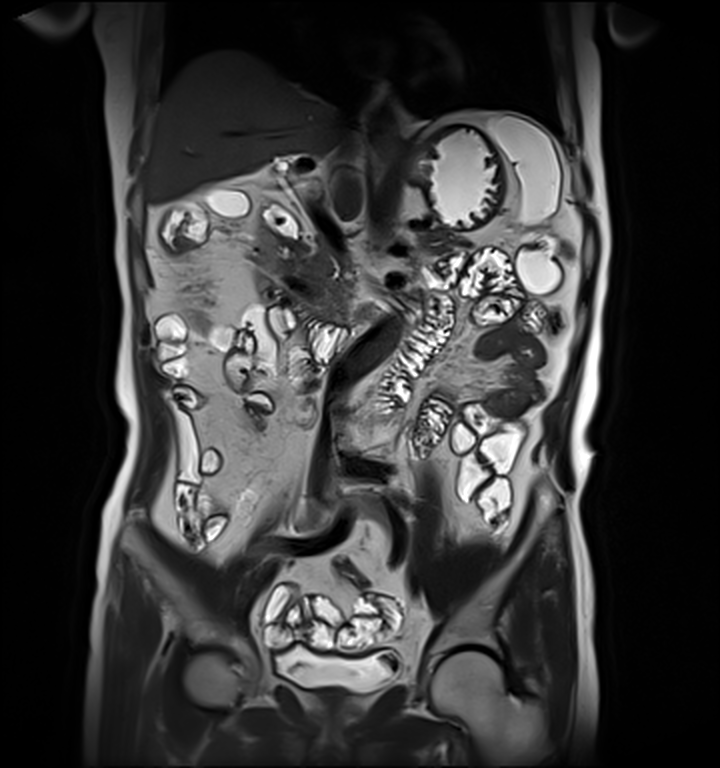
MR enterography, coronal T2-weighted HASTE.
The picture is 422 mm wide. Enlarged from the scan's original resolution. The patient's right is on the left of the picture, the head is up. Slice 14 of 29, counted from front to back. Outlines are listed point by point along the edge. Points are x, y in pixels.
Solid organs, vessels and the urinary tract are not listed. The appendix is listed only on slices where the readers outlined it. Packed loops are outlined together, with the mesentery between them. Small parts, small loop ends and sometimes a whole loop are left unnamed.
Seen on this image: the stomach on the patient's left, the duodenum on both sides of the midline, the jejunum/ileum on both sides of the midline, the ascending colon on the patient's right, the transverse colon on the patient's right, the descending colon on the patient's left and the sigmoid colon.
{"stomach": "outline 444,124 467,124 485,132 503,164 503,203 487,223 465,233 440,225 428,209 422,190 410,183 418,169 418,144", "duodenum": "outline 270,200 283,202 283,207 301,224 301,239 297,245 277,246 279,269 269,274 271,281 289,290 298,302 322,316 333,318 338,324 369,326 329,365 316,363 304,339 300,318 281,299 262,301 258,293 258,274 268,272 254,259 254,246 258,245 258,226 262,225 260,212 264,206 270,205; outline 370,294 375,294 378,298 385,298 386,296 409,298 419,308 419,313 410,315 403,307 401,309 372,307 368,303", "jejunum/ileum": "outline 166,314 177,314 187,326 185,355 189,358 189,385 205,398 199,404 201,409 189,414 195,424 197,457 210,446 221,454 219,471 213,475 204,473 201,485 213,502 213,511 227,514 227,529 219,539 207,544 205,553 190,545 172,525 178,485 176,476 180,473 180,442 176,433 176,414 168,409 162,397 162,392 170,388 154,353 158,349 154,329 156,320; outline 270,300 283,302 295,314 295,329 288,331 285,339 278,339 273,334 273,341 277,344 275,379 251,368 247,389 265,390 275,402 275,411 263,416 267,427 260,431 244,405 244,394 234,393 224,379 224,372 220,369 224,352 210,345 210,334 220,324 241,328 240,316 244,310 252,304 263,306; outline 282,580 297,584 296,598 304,592 317,592 333,600 342,620 354,617 352,604 366,594 393,596 399,604 401,627 391,639 361,653 342,653 337,647 320,649 299,641 270,649 262,641 260,622 270,594, minus the area inside outline 282,612 285,612 285,619 283,620 283,623 281,625 279,623 272,623 280,617; outline 294,344 299,344 309,354 315,372 299,391 290,383 288,369 290,348; outline 484,246 495,246 498,252 507,254 515,272 515,285 525,292 525,297 519,300 517,313 513,314 519,319 511,319 520,326 524,325 522,304 526,300 535,300 545,308 543,327 531,334 541,340 543,353 549,356 547,365 535,368 535,373 545,384 545,399 538,401 525,415 484,435 473,449 465,453 450,453 448,429 439,445 425,459 410,461 406,457 410,422 418,419 418,408 430,392 447,396 451,402 453,426 458,423 460,404 508,387 500,381 500,372 514,359 512,354 493,361 480,361 472,351 474,340 484,330 493,332 498,326 474,325 468,319 474,306 467,301 458,301 452,295 451,333 443,347 423,362 423,369 413,378 407,405 401,411 392,409 387,415 382,415 372,405 372,396 382,387 380,378 394,350 424,319 430,307 428,300 436,294 446,293 443,289 426,289 422,270 426,266 437,266 444,258 457,256 462,250 475,254", "ascending colon": "outline 162,226 168,230 177,226 197,247 183,253 166,253 156,241 156,232; outline 190,310 196,314 201,312 209,320 209,329 205,333 200,333 190,323", "transverse colon": "outline 180,200 199,200 211,216 209,239 203,247 177,225 168,229 160,223 162,214", "descending colon": "outline 516,418 527,422 529,437 509,476 513,505 491,521 484,521 473,499 464,503 454,493 456,470 466,452; outline 496,114 523,116 539,126 561,158 563,199 553,216 551,233 557,238 563,285 547,297 532,297 524,289 514,263 514,250 522,245 522,234 514,235 500,221 514,203 518,180 500,148 486,133 486,122", "sigmoid colon": "outline 334,554 351,556 371,585 360,591 347,579 338,577 332,569"}